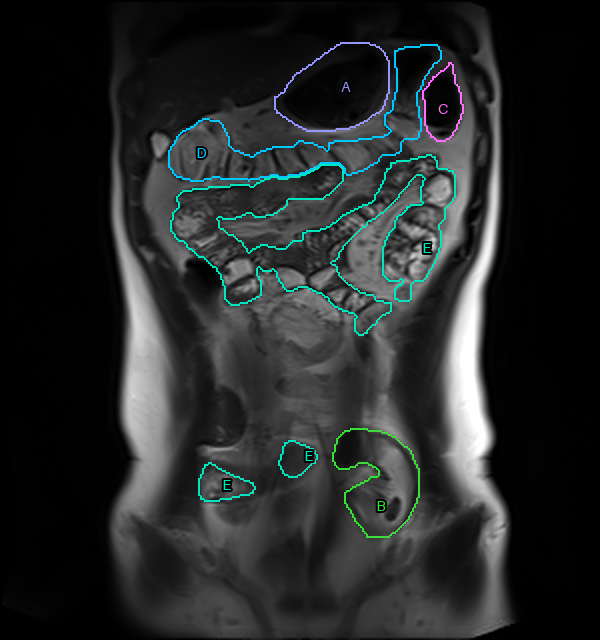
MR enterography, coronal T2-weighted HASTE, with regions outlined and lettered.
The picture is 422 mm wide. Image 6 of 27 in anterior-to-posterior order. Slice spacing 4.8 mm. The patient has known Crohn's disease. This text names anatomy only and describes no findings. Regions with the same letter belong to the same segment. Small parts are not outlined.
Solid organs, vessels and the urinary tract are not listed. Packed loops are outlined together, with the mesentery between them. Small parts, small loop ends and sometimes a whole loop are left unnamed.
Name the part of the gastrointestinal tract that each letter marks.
A: stomach
B: sigmoid colon
C: descending colon
D: transverse colon
E: small intestine